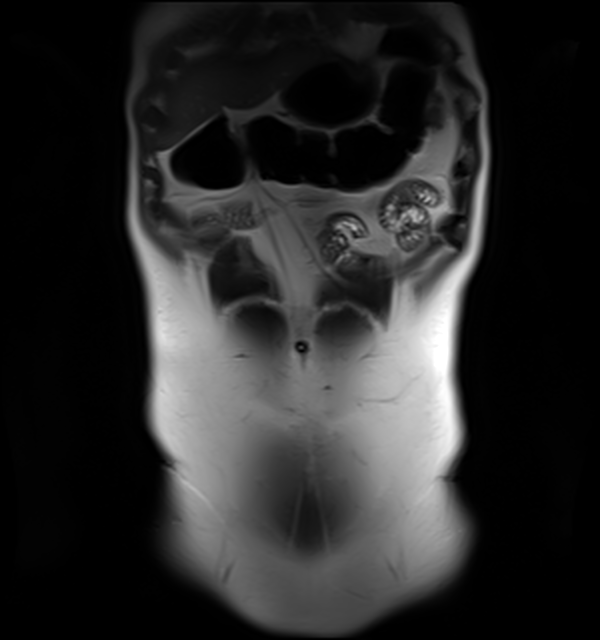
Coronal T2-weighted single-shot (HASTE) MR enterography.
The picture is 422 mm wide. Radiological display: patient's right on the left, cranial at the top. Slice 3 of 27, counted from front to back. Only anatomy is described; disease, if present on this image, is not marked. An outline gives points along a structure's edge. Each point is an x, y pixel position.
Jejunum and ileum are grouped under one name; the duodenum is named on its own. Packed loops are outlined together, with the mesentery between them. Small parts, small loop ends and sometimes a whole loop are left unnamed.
Stomach: outline 318,46 331,46 354,58 369,58 379,70 381,91 377,103 361,119 331,127 314,127 292,119 280,105 278,92.
The jejunum/ileum appears in 2 parts: outline 336,212 357,214 365,222 365,237 352,237 347,242 345,251 339,254 335,265 330,265 320,251 320,234 324,231 328,216; outline 406,180 425,180 441,194 441,203 425,210 429,218 429,237 417,251 400,249 396,238 376,221 376,208 384,194.
Transverse colon: outline 400,54 423,54 433,62 439,89 451,104 451,117 445,125 427,134 415,154 413,165 389,185 365,193 344,193 260,179 250,171 239,187 202,189 182,185 170,177 168,154 194,132 205,128 220,112 227,112 232,128 245,124 256,114 269,114 316,132 335,132 356,122 371,122 380,111 388,70.